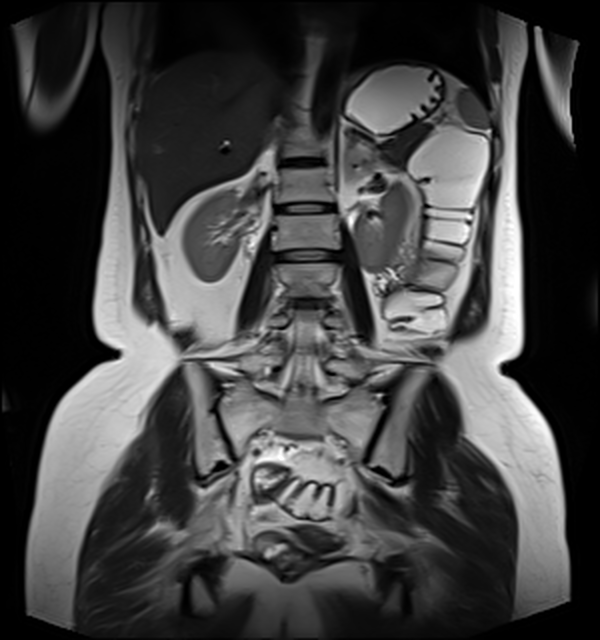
MR enterography, coronal T2-weighted HASTE.
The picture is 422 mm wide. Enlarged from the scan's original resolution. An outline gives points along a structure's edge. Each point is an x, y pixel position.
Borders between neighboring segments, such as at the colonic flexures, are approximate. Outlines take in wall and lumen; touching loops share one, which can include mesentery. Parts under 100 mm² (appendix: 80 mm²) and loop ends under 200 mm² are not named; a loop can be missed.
Seen on this image: the stomach on the patient's left, the duodenum, the small bowel on the patient's left, the descending colon on the patient's left, the sigmoid colon and the rectum.
The stomach lies at outline 396,60 419,60 431,64 445,80 445,97 425,119 393,135 376,137 342,115 342,102 348,90 364,74.
The duodenum is seen at outline 250,208 257,208 259,212 261,231 257,236 257,251 253,255 244,255 240,246 248,231 246,212.
The small bowel lies at outline 408,246 413,248 413,253 417,256 417,271 413,279 394,287 387,295 378,297 372,283 374,274 384,266 401,262.
The descending colon occupies outline 438,124 455,124 466,130 483,132 489,138 489,165 473,210 465,255 457,264 457,277 443,292 447,310 445,327 429,339 398,343 390,337 388,326 380,315 380,304 394,288 411,282 418,271 422,198 406,173 406,164.
Sigmoid colon: outline 262,462 287,466 302,480 343,484 347,492 345,511 327,521 308,521 292,517 275,501 256,501 250,489 250,472.
Rectum: outline 268,530 275,530 284,540 307,554 311,561 295,573 284,573 275,565 264,561 254,547 252,538 256,532.